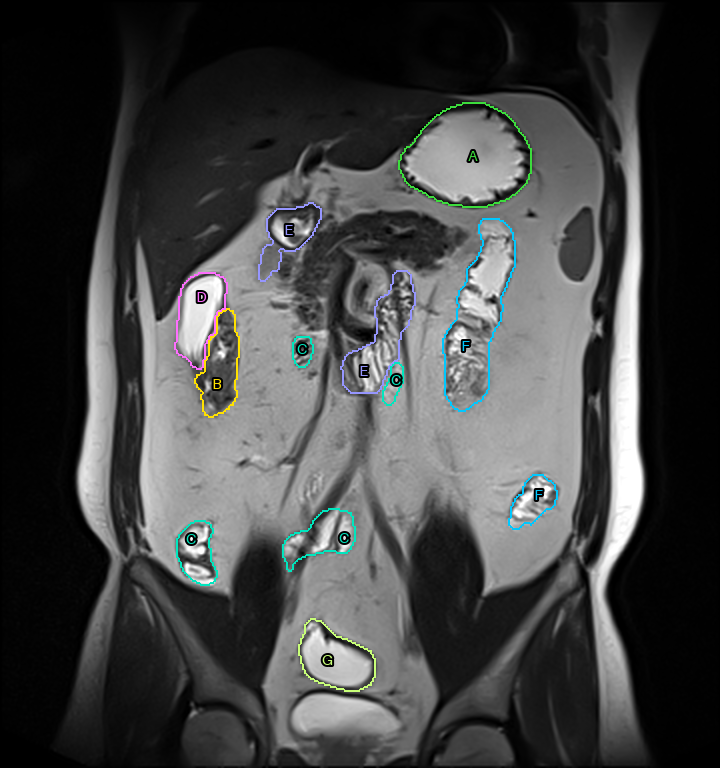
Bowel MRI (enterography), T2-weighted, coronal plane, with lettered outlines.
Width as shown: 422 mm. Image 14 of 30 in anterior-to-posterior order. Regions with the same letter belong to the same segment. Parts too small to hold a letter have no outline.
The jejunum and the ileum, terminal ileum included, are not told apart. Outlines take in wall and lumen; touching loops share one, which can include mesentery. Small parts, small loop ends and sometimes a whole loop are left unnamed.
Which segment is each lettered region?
A: stomach
B: cecum
C: small intestine
D: ascending colon
E: duodenum
F: descending colon
G: sigmoid colon